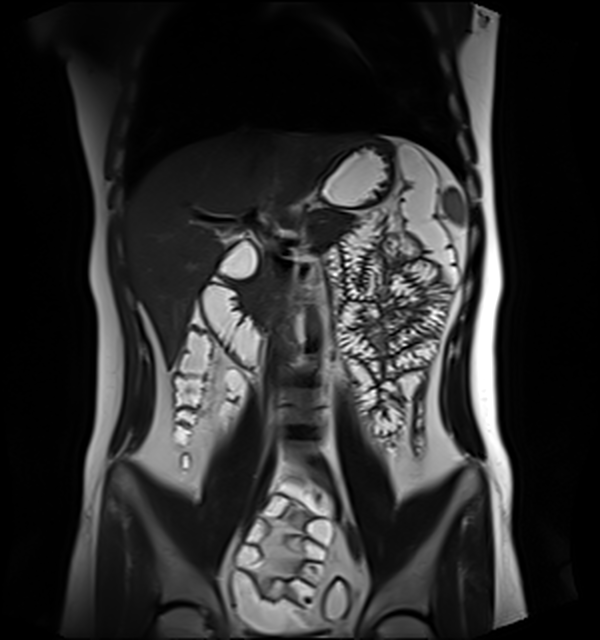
Coronal T2-weighted MRI of the abdomen and pelvis (MR enterography).
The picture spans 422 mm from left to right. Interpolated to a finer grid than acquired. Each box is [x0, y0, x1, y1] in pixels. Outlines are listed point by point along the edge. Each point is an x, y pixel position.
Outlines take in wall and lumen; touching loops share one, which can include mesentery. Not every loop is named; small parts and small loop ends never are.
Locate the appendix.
Box [180, 450, 189, 477].
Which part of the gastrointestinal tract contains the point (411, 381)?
Small intestine (jejunum and ileum).
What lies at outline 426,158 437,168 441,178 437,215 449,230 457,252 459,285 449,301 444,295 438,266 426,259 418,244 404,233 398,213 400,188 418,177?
Descending colon.
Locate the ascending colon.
Outline 198,308 213,342 213,359 191,439 180,447 172,439 174,410 170,376 182,355 192,314.
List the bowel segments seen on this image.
This slice shows the stomach on the patient's left, the duodenum on both sides of the midline, the small intestine (jejunum and ileum) on both sides of the midline, the appendix on the patient's right, the ascending colon on the patient's right, the transverse colon on the patient's left, the descending colon on the patient's left and the sigmoid colon on the patient's left.